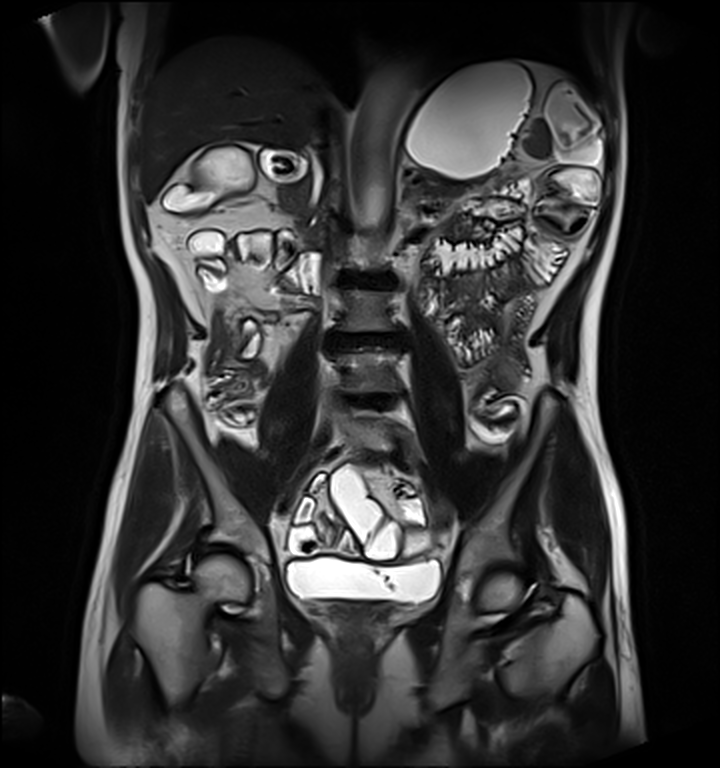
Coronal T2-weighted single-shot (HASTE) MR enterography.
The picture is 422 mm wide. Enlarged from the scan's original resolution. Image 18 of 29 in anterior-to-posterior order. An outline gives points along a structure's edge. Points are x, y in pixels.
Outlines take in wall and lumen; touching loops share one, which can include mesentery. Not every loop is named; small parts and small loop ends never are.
Seen on this image: the stomach on the patient's left, the duodenum on the patient's right, the small intestine on both sides of the midline, the cecum on the patient's right, the ascending colon on the patient's right, the transverse colon on the patient's right, the descending colon on the patient's left and the sigmoid colon.
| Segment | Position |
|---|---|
| stomach | outline (498, 56) (519, 60) (535, 78) (535, 101) (511, 155) (493, 173) (473, 181) (452, 181) (416, 165) (406, 155) (400, 138) (418, 100) (454, 68) |
| duodenum | outline (264, 146) (305, 152) (311, 158) (311, 175) (297, 183) (272, 183) (258, 165) (258, 150); outline (306, 250) (319, 250) (323, 254) (323, 289) (319, 297) (304, 297) (278, 283) (278, 274) |
| small intestine | outline (208, 228) (217, 228) (228, 236) (254, 228) (289, 228) (297, 238) (297, 255) (277, 274) (277, 283) (291, 293) (272, 291) (276, 272) (271, 267) (258, 269) (237, 261) (229, 262) (227, 289) (223, 293) (206, 291) (194, 273) (194, 258) (186, 240) (192, 232); outline (242, 316) (253, 316) (261, 322) (263, 349) (259, 359) (267, 368) (267, 383) (253, 400) (257, 408) (255, 423) (247, 429) (228, 429) (206, 407) (204, 386) (215, 380) (222, 368) (246, 367) (232, 355) (232, 334) (228, 329) (233, 330); outline (318, 472) (325, 472) (327, 477) (325, 485) (315, 492) (317, 511) (343, 524) (357, 544) (359, 557) (346, 557) (331, 549) (311, 557) (296, 557) (286, 549) (290, 518) (308, 482); outline (400, 480) (411, 482) (417, 488) (427, 523) (404, 523) (394, 495) (394, 486); outline (548, 170) (539, 180) (539, 197) (531, 213) (540, 228) (567, 240) (569, 257) (549, 287) (540, 289) (537, 297) (526, 293) (515, 304) (501, 353) (489, 362) (489, 377) (476, 389) (458, 367) (440, 326) (422, 311) (420, 258) (440, 228) (424, 221) (418, 206) (424, 198) (437, 198) (453, 206) (464, 196) (483, 194) (506, 178) (539, 176) |
| cecum | outline (224, 328) (229, 334) (229, 357) (225, 360) (225, 367) (210, 375) (204, 365) (204, 352) |
| ascending colon | outline (226, 142) (243, 144) (253, 150) (257, 185) (247, 195) (216, 193) (200, 187) (190, 177) (190, 162) (202, 150) |
| transverse colon | outline (188, 178) (193, 178) (200, 188) (216, 194) (241, 197) (222, 201) (207, 215) (195, 219) (168, 213) (160, 205) (164, 190) (174, 182) |
| descending colon | outline (526, 294) (539, 300) (539, 309) (523, 336) (529, 344) (533, 377) (521, 386) (525, 405) (513, 439) (507, 445) (486, 443) (468, 429) (470, 400) (490, 377) (490, 362) (502, 353) (514, 321) (514, 308); outline (556, 80) (573, 82) (603, 116) (605, 153) (599, 170) (603, 191) (583, 231) (573, 239) (540, 227) (532, 213) (540, 197) (540, 180) (556, 167) (552, 134) (542, 115) (546, 92) |
| sigmoid colon | outline (340, 462) (351, 462) (359, 468) (371, 493) (390, 516) (402, 524) (431, 528) (437, 540) (435, 549) (411, 561) (368, 563) (328, 501) (328, 474) |